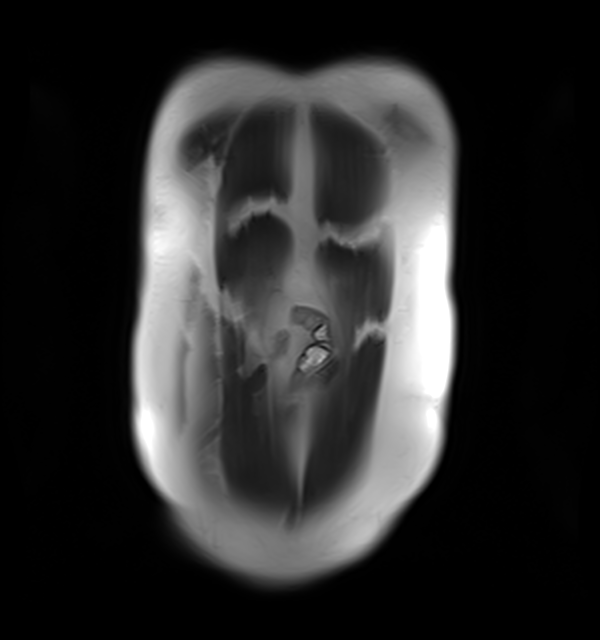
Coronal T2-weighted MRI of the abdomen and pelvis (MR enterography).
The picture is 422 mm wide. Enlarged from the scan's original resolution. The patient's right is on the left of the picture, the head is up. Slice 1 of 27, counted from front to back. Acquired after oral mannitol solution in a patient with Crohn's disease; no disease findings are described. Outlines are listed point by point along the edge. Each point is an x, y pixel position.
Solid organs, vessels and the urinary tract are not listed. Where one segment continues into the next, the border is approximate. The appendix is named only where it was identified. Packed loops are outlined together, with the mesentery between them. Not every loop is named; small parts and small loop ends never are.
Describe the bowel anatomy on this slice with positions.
The small intestine lies in 3 separate regions: outline 260,366 265,366 263,387 253,393 246,393 242,389 244,382; outline 282,330 285,330 289,334 289,343 285,346 285,351 281,355 276,355 272,351 272,348 274,347 274,342 278,339 278,334; outline 296,306 317,310 327,318 331,334 329,357 337,362 337,367 323,381 309,387 286,391 286,380 296,367 298,356 314,341 305,327 292,321 292,310.